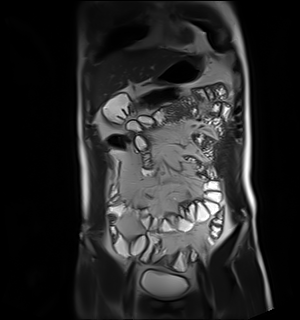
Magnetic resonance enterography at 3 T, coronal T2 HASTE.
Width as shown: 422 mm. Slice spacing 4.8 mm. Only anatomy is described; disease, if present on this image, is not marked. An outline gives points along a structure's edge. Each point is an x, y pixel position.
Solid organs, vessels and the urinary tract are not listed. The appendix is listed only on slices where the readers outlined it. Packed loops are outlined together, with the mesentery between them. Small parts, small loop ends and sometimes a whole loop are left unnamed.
Stomach and bowel:
- Stomach: outline (188, 55) (200, 55) (203, 58) (204, 67) (197, 79) (190, 82) (168, 85) (161, 85) (154, 82) (153, 79) (156, 76)
- Small intestine: outline (217, 82) (223, 83) (228, 88) (226, 98) (220, 99) (216, 97) (215, 99) (213, 98) (210, 100) (200, 100) (197, 104) (197, 110) (203, 109) (209, 112) (216, 101) (224, 101) (231, 106) (231, 111) (225, 122) (226, 133) (223, 138) (219, 140) (221, 142) (213, 161) (218, 175) (215, 180) (220, 183) (222, 193) (222, 199) (218, 205) (220, 206) (219, 209) (208, 220) (196, 222) (189, 230) (184, 232) (152, 232) (144, 228) (138, 217) (134, 215) (132, 211) (130, 211) (121, 216) (115, 225) (116, 227) (129, 241) (132, 241) (138, 235) (145, 234) (148, 243) (137, 256) (132, 254) (129, 255) (127, 258) (121, 256) (113, 249) (109, 231) (109, 220) (105, 213) (108, 208) (106, 203) (110, 199) (108, 193) (111, 184) (113, 183) (113, 181) (110, 178) (112, 172) (109, 166) (107, 165) (107, 155) (109, 154) (110, 156) (114, 157) (121, 163) (119, 177) (116, 181) (119, 184) (118, 193) (120, 199) (125, 200) (127, 206) (130, 200) (133, 199) (136, 208) (147, 208) (147, 213) (152, 215) (160, 222) (167, 212) (179, 214) (179, 202) (186, 199) (197, 199) (201, 201) (203, 199) (204, 192) (202, 185) (207, 182) (209, 178) (202, 178) (197, 176) (197, 171) (194, 169) (190, 162) (181, 157) (183, 155) (192, 155) (200, 160) (203, 166) (205, 163) (210, 161) (193, 143) (191, 139) (192, 133) (198, 131) (209, 135) (217, 141) (220, 139) (218, 138) (217, 132) (211, 123) (198, 121) (191, 118) (184, 118) (179, 122) (171, 124) (143, 127) (143, 130) (140, 134) (146, 138) (151, 149) (150, 158) (154, 171) (150, 176) (144, 176) (140, 171) (143, 166) (141, 163) (141, 154) (134, 151) (132, 139) (124, 151) (114, 148) (109, 150) (105, 149) (103, 140) (113, 133) (123, 135) (129, 132) (125, 127) (127, 121) (135, 119) (139, 115) (150, 116) (158, 108) (176, 103) (180, 97) (186, 97) (192, 94) (190, 91) (191, 88) (214, 84)
- Ascending colon: outline (111, 97) (115, 97) (116, 103) (126, 114) (121, 127) (113, 127) (109, 125) (102, 116) (101, 108)
- Transverse colon: outline (165, 87) (181, 88) (182, 91) (180, 92) (178, 99) (175, 101) (166, 101) (151, 109) (142, 107) (137, 110) (136, 115) (127, 115) (117, 103) (117, 99) (114, 96) (119, 92) (125, 92) (133, 100) (153, 89)
- Sigmoid colon: outline (147, 232) (159, 235) (162, 238) (162, 245) (157, 253) (155, 252) (152, 255) (152, 263) (159, 260) (165, 255) (171, 255) (175, 253) (179, 248) (181, 248) (185, 252) (189, 254) (190, 252) (186, 246) (190, 244) (191, 244) (191, 246) (198, 253) (198, 258) (191, 266) (187, 264) (186, 270) (183, 272) (174, 271) (169, 268) (164, 267) (162, 265) (152, 265) (142, 262) (139, 259) (139, 256) (149, 244) (149, 240) (146, 235); outline (223, 205) (224, 205) (223, 229) (220, 236) (217, 239) (213, 240) (214, 244) (211, 245) (207, 240) (207, 238) (209, 236) (208, 231) (210, 229) (208, 225) (210, 220) (215, 217) (214, 215)